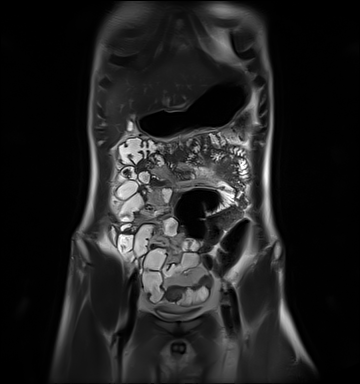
MR enterography, coronal T2-weighted HASTE.
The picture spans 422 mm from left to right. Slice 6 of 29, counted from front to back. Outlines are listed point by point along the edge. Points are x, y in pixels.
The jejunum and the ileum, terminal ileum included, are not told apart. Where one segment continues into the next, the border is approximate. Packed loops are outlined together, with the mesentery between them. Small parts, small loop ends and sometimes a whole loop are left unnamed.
Stomach: outline (241, 76) (245, 79) (250, 88) (250, 99) (246, 106) (226, 124) (218, 128) (193, 130) (171, 137) (155, 137) (138, 129) (136, 124) (137, 114) (162, 107) (179, 109) (192, 102) (212, 85) (234, 80).
Small intestine: outline (227, 145) (239, 145) (246, 150) (250, 179) (245, 189) (249, 198) (249, 204) (245, 210) (243, 207) (236, 205) (219, 209) (223, 198) (216, 189) (220, 179) (215, 174) (199, 175) (193, 179) (180, 180) (166, 166) (156, 167) (153, 170) (157, 175) (166, 180) (166, 184) (172, 188) (176, 194) (182, 194) (175, 206) (170, 204) (169, 214) (175, 217) (183, 226) (184, 232) (180, 232) (169, 238) (158, 232) (149, 242) (167, 247) (166, 262) (172, 263) (180, 260) (182, 252) (180, 245) (185, 236) (204, 242) (198, 251) (200, 263) (191, 268) (186, 274) (176, 273) (170, 277) (165, 277) (162, 286) (165, 289) (172, 285) (190, 286) (195, 283) (200, 284) (201, 278) (207, 273) (212, 276) (213, 283) (209, 287) (210, 294) (208, 298) (195, 307) (178, 306) (165, 299) (157, 303) (152, 303) (147, 299) (142, 288) (139, 269) (133, 263) (125, 260) (116, 248) (119, 230) (115, 217) (118, 216) (120, 207) (113, 207) (109, 203) (109, 191) (114, 185) (114, 179) (121, 169) (129, 166) (135, 167) (156, 153) (172, 154) (176, 151) (186, 151) (191, 154) (205, 154) (210, 149) (221, 149), minus the area inside outline (156, 189) (158, 189) (162, 202) (158, 205) (148, 202) (148, 195) and outline (141, 215) (145, 215) (151, 220) (155, 220) (155, 222) (147, 221) (138, 225) (136, 224) (135, 220).
The cecum is seen at outline (111, 224) (115, 226) (118, 230) (118, 237) (115, 240) (115, 247) (113, 243) (108, 239) (107, 229).
The transverse colon lies at outline (247, 110) (250, 112) (251, 119) (245, 129) (244, 139) (238, 144) (230, 144) (226, 142) (223, 146) (219, 148) (210, 148) (205, 153) (191, 153) (186, 150) (176, 150) (172, 153) (156, 152) (142, 159) (137, 164) (125, 165) (120, 169) (115, 167) (115, 151) (117, 146) (131, 136) (138, 136) (143, 139) (150, 138) (165, 143) (172, 140) (184, 141) (196, 134) (216, 132) (227, 127) (233, 122) (238, 114).
The sigmoid colon occupies outline (190, 188) (208, 188) (220, 194) (222, 198) (221, 204) (211, 212) (206, 211) (206, 218) (230, 206) (236, 206) (244, 209) (244, 217) (249, 220) (245, 248) (235, 265) (229, 268) (222, 275) (203, 266) (199, 254) (200, 248) (205, 243) (213, 245) (207, 253) (213, 257) (219, 243) (211, 243) (198, 236) (189, 235) (184, 227) (184, 223) (174, 214) (175, 207) (183, 196) (183, 193), minus the area inside outline (224, 231) (227, 231) (226, 232) (226, 234) (224, 236) (224, 237) (223, 237) (222, 239) (219, 242) (220, 238) (221, 237) (221, 236) (222, 235) (222, 234).